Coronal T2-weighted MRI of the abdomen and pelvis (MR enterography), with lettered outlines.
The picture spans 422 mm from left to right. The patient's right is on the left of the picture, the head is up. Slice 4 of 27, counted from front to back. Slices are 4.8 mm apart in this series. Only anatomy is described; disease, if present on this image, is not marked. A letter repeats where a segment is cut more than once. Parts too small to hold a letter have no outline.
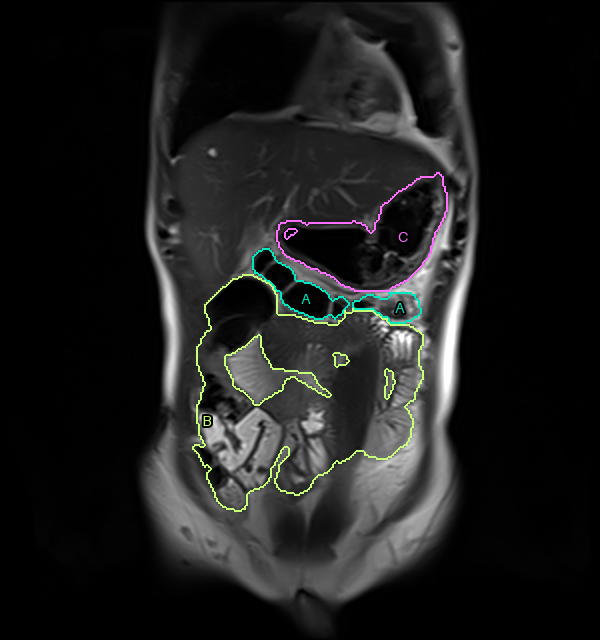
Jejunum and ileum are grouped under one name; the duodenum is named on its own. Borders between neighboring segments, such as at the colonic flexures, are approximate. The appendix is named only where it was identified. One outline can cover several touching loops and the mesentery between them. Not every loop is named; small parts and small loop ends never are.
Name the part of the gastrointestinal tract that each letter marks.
A: transverse colon
B: small bowel
C: stomach